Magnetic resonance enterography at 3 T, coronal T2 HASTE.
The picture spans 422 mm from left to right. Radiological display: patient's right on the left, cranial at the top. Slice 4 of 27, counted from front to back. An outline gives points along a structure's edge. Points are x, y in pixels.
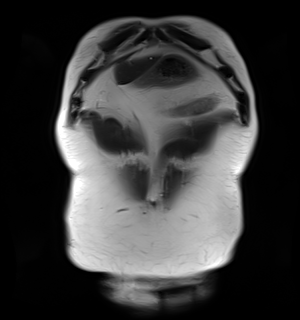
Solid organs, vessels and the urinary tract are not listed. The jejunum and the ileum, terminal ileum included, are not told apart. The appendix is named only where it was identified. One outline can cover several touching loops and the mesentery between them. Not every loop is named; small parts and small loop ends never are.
This slice shows the stomach, the transverse colon and the sigmoid colon.
{"stomach": "outline 170,55 179,56 189,62 195,68 196,77 192,81 170,85 154,85 150,87 135,86 135,82 139,77 143,75 157,62", "transverse colon": "outline 207,97 212,97 217,101 217,104 214,108 183,116 169,115 165,112 166,108 172,108 190,101 200,100", "sigmoid colon": "outline 173,138 191,139 197,144 198,149 196,153 189,158 170,158 164,166 159,167 157,164 158,153 162,147"}